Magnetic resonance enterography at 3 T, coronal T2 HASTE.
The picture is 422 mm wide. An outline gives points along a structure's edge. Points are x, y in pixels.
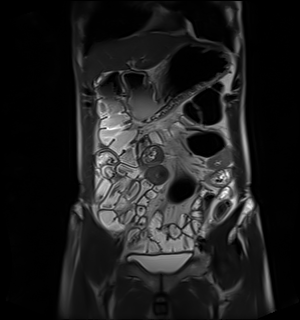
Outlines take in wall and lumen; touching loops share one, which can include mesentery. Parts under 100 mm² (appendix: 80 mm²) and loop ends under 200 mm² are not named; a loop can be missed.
Seen on this image: the stomach on both sides of the midline, the small bowel on both sides of the midline, the transverse colon on both sides of the midline and the sigmoid colon.
The stomach lies at outline (186, 42) (214, 42) (225, 47) (230, 54) (230, 66) (227, 71) (198, 93) (182, 100) (167, 115) (158, 121) (148, 123) (137, 119) (128, 105) (128, 97) (125, 88) (121, 83) (121, 74) (128, 70) (146, 72) (149, 80) (154, 83) (156, 93) (158, 95) (160, 85) (158, 83) (158, 79) (155, 76) (155, 71) (167, 60) (167, 58) (180, 45).
The small bowel lies at outline (152, 145) (157, 145) (164, 152) (164, 160) (161, 163) (167, 169) (168, 178) (161, 184) (162, 188) (157, 195) (149, 201) (145, 214) (149, 221) (152, 214) (160, 207) (162, 207) (165, 215) (163, 225) (170, 223) (176, 225) (181, 218) (180, 214) (189, 212) (193, 202) (200, 195) (198, 192) (198, 189) (201, 186) (199, 181) (204, 180) (214, 170) (208, 168) (206, 164) (207, 159) (218, 155) (225, 148) (231, 148) (232, 162) (228, 166) (231, 167) (232, 170) (230, 187) (233, 198) (220, 199) (215, 197) (211, 191) (203, 194) (203, 207) (207, 218) (203, 226) (194, 236) (194, 239) (192, 240) (195, 246) (190, 251) (175, 251) (166, 254) (135, 253) (129, 248) (127, 241) (127, 233) (132, 226) (130, 224) (127, 225) (125, 229) (121, 232) (114, 232) (105, 228) (97, 216) (98, 204) (94, 198) (95, 154) (99, 150) (106, 148) (116, 155) (119, 160) (125, 164) (127, 167) (131, 169) (138, 168) (143, 173) (145, 170) (140, 167) (142, 163) (142, 154) (148, 146), not counting the area inside outline (128, 202) (129, 202) (131, 204) (131, 208) (130, 209) (127, 209) (125, 211) (123, 211) (120, 214) (118, 214) (116, 212) (116, 211) (117, 210) (118, 211) (120, 211) (126, 205) (126, 204).
The transverse colon occupies outline (115, 71) (118, 73) (120, 98) (123, 101) (126, 111) (131, 116) (133, 126) (139, 131) (136, 140) (140, 139) (151, 131) (167, 129) (173, 122) (178, 120) (182, 111) (182, 105) (185, 101) (198, 94) (217, 80) (221, 81) (224, 86) (220, 94) (223, 115) (222, 119) (218, 123) (210, 126) (196, 125) (195, 128) (192, 130) (174, 129) (171, 136) (161, 144) (151, 144) (144, 149) (139, 158) (140, 164) (138, 167) (126, 165) (116, 154) (104, 146) (98, 137) (100, 118) (94, 91).
Sigmoid colon, 4 separate parts: outline (183, 172) (195, 178) (196, 188) (193, 194) (188, 198) (179, 203) (172, 203) (167, 200) (166, 195) (172, 183); outline (204, 131) (213, 131) (222, 135) (226, 142) (225, 147) (221, 151) (208, 157) (202, 157) (191, 151) (186, 141) (187, 136) (191, 133); outline (205, 193) (211, 193) (213, 195) (213, 199) (211, 201) (210, 206) (207, 210) (206, 210) (204, 207) (204, 194); outline (224, 199) (230, 200) (232, 203) (229, 211) (219, 221) (214, 220) (208, 224) (208, 220) (214, 217) (211, 214) (215, 209) (215, 205) (219, 201).